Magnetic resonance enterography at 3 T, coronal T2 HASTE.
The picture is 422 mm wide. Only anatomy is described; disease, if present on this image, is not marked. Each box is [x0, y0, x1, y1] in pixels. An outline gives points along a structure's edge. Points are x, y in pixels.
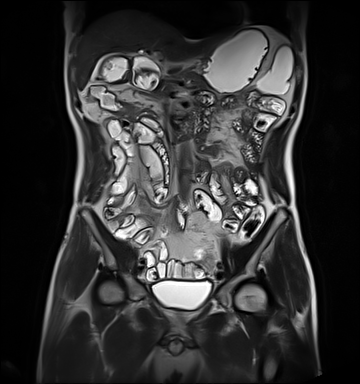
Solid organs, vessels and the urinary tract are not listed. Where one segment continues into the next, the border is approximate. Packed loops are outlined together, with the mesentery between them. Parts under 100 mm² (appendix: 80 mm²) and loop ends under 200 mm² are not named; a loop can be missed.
The stomach appears in 2 parts: box [96, 54, 131, 85]; box [201, 27, 269, 93].
The duodenum appears in 2 parts: box [130, 55, 161, 91]; outline 201,90 208,90 212,92 216,96 216,101 211,105 206,104 204,106 201,126 198,129 199,133 194,137 184,139 179,144 176,144 173,141 173,138 182,129 182,122 195,110 195,96.
Small intestine, 3 separate parts: box [102, 103, 169, 246]; outline 159,240 165,243 169,259 193,261 193,251 196,248 204,249 213,258 214,262 209,274 198,280 161,279 154,282 148,281 145,278 146,266 142,255 145,251 151,250 156,256 159,250 157,242; outline 249,89 254,89 263,96 282,98 286,103 286,108 281,117 270,127 263,141 260,156 261,168 258,177 263,197 260,203 251,209 247,218 241,222 237,232 229,233 221,227 220,222 224,216 221,207 216,204 210,196 207,191 207,185 196,180 196,170 202,160 207,160 212,167 223,162 229,162 235,167 244,164 240,152 243,141 232,126 233,121 239,118 243,110 247,107 244,101 240,99 234,108 226,110 215,106 210,114 212,116 212,123 209,132 204,138 206,144 214,142 218,144 219,151 216,156 200,152 196,137 201,134 199,129 202,126 203,116 206,113 206,105 213,105 217,101 217,97 220,98 232,94 238,95, minus the area inside outline 222,176 224,176 227,179 229,184 231,194 233,197 233,201 231,203 230,203 230,198 222,185.
Transverse colon, 2 separate parts: box [87, 84, 122, 112]; outline 283,43 290,45 295,53 295,66 289,89 282,95 262,94 253,87 253,84 270,67 277,47.
The descending colon is seen at outline 258,204 263,205 266,211 264,222 261,225 252,222 248,218 248,215 252,209.
Sigmoid colon, 3 separate parts: box [175, 201, 186, 230]; outline 196,188 205,190 215,204 220,207 223,216 218,223 209,221 206,217 206,213 193,205 193,191; outline 246,219 248,219 258,226 250,236 241,239 237,233 242,222.